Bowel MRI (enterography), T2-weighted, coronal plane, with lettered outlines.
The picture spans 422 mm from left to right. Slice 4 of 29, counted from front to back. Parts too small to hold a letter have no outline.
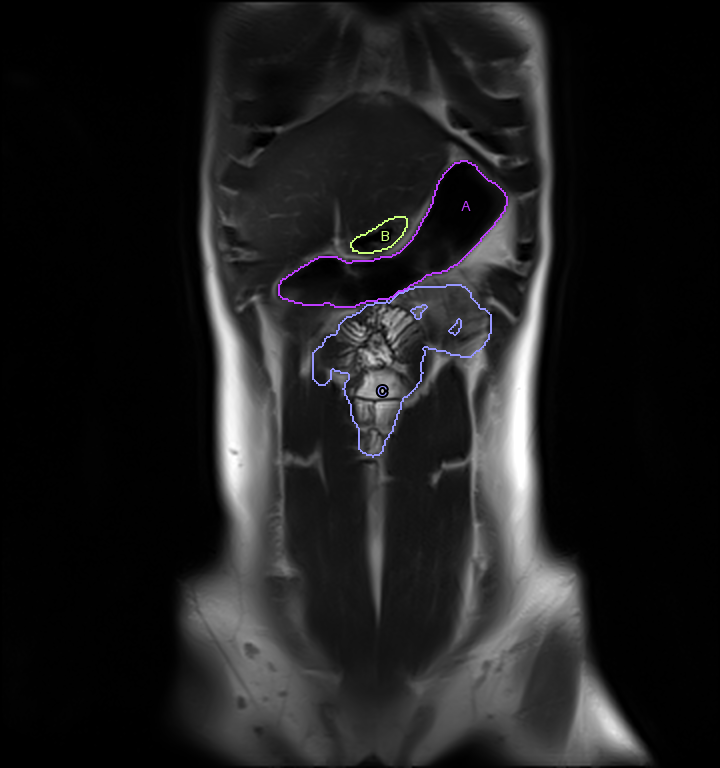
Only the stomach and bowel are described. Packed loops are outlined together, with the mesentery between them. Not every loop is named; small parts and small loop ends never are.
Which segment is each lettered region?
A: transverse colon
B: stomach
C: small bowel